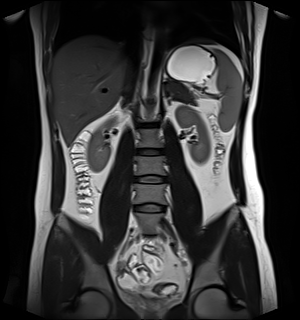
Coronal T2-weighted single-shot (HASTE) MR enterography.
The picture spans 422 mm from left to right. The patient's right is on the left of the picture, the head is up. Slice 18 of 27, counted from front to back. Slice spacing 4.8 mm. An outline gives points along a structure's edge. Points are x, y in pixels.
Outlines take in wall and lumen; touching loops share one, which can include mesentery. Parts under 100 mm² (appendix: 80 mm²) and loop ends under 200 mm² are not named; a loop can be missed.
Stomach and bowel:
- Stomach: outline (186, 44) (200, 45) (208, 49) (216, 58) (217, 66) (213, 74) (203, 85) (179, 81) (171, 78) (166, 73) (165, 64) (170, 53) (175, 48)
- Small intestine: outline (146, 241) (152, 241) (157, 249) (157, 254) (160, 259) (157, 271) (150, 275) (150, 279) (146, 283) (138, 282) (135, 286) (128, 289) (120, 287) (117, 282) (117, 262) (126, 261) (132, 253) (136, 254) (140, 261) (142, 245)
- Ascending colon: outline (82, 130) (87, 130) (91, 133) (91, 137) (84, 144) (84, 153) (89, 168) (87, 172) (90, 176) (89, 182) (93, 198) (93, 211) (85, 217) (82, 216) (78, 211) (75, 192) (76, 178) (69, 156) (69, 149)
- Descending colon: outline (209, 114) (215, 115) (215, 122) (218, 132) (225, 146) (225, 152) (219, 166) (219, 172) (217, 174) (213, 172) (213, 162) (216, 159) (216, 140) (213, 134) (211, 124) (208, 119)
- Sigmoid colon: outline (167, 282) (175, 283) (178, 286) (176, 292) (173, 295) (159, 295) (152, 291) (152, 288) (155, 284)